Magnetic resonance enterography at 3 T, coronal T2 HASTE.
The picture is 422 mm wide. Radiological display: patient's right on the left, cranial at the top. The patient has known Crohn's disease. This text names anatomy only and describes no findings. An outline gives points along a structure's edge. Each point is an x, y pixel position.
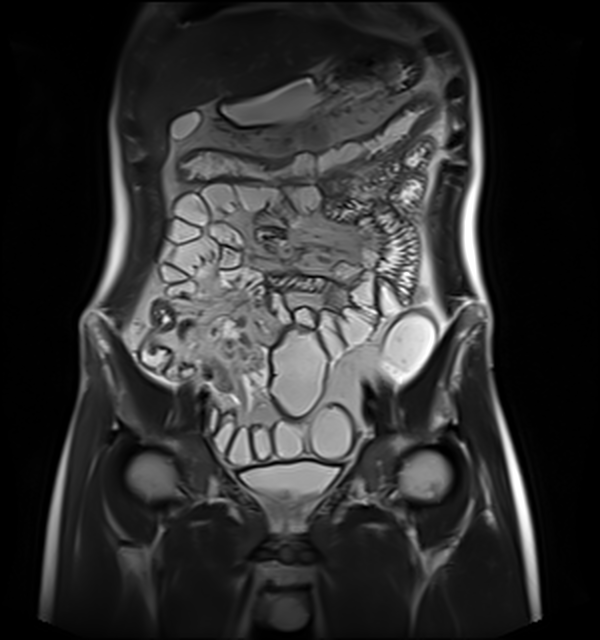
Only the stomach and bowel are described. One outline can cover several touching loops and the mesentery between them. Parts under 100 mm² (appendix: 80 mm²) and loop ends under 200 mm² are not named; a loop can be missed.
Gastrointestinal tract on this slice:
- Stomach: outline 370,40 389,40 411,48 423,62 423,77 401,93 378,91 365,99 358,99 351,107 328,107 285,125 242,129 230,125 216,113 218,100 228,96 257,94 302,74 319,80 350,50
- Small intestine: outline 144,338 151,338 154,342 171,348 176,362 195,364 197,373 191,379 178,381 177,385 160,381 148,373 134,355; outline 420,134 429,134 435,140 435,151 427,166 427,189 417,216 421,240 417,287 411,303 382,321 365,343 346,351 334,361 315,329 297,325 284,327 263,305 256,307 243,291 222,291 213,277 199,282 199,289 203,292 201,299 173,302 177,317 180,320 191,318 193,327 183,335 177,329 160,333 152,327 148,317 150,302 164,295 164,284 158,275 158,256 168,220 172,217 172,202 178,194 199,190 210,182 317,182 338,172 355,172 372,158 387,154, not counting the area inside outline 240,210 253,218 253,239 268,250 283,246 294,222 300,216 314,212 336,224 353,226 364,238 373,240 373,245 361,248 359,263 345,259 336,261 331,275 312,275 303,271 266,273 244,261 244,234 228,221 and outline 294,292 299,292 300,294 321,294 323,296 323,305 317,309 311,305 306,305 305,303 290,305 288,296; outline 206,366 221,368 225,372 233,384 233,395 239,398 239,403 229,393 210,385 202,377 202,368; outline 212,406 220,410 235,410 240,426 267,426 280,418 297,422 303,432 305,449 291,459 270,459 241,467 232,465 214,449 206,431 206,420; outline 218,316 233,318 241,330 241,337 239,339 214,337 212,328 214,320; outline 260,346 269,346 267,361 271,375 267,382 267,393 253,403 248,403 240,389 238,376 260,361
- Transverse colon: outline 416,94 429,94 435,98 439,106 435,121 423,133 404,141 399,147 347,171 338,171 317,181 287,183 210,181 205,185 186,185 176,179 176,160 194,148 217,148 270,162 285,160 298,150 319,152 348,138 359,138 373,132
- Descending colon: outline 406,308 425,308 437,322 437,339 415,377 403,387 396,387 382,371 380,340 396,314
- Sigmoid colon: outline 288,326 315,330 333,360 327,372 323,397 301,421 284,419 268,395 272,375 268,361 270,348; outline 330,402 339,402 351,412 359,432 353,451 339,461 320,459 308,447 308,424 312,416